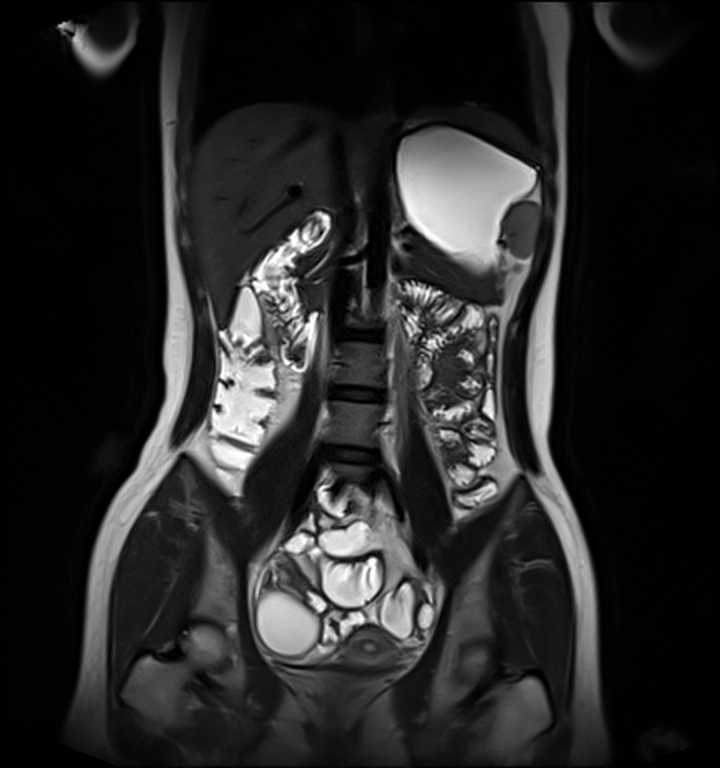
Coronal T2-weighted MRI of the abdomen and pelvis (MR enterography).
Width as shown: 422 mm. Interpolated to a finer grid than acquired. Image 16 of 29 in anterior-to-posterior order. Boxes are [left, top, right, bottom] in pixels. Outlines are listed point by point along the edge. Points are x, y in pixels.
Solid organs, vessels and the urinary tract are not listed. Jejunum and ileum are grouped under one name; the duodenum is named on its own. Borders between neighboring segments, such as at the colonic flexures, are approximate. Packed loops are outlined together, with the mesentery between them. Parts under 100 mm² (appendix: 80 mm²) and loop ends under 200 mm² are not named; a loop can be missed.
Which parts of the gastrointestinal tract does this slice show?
Seen on this image: the stomach on the left side, the duodenum on both sides, the small intestine on both sides, the ascending colon on the right side, the transverse colon on both sides and the sigmoid colon.
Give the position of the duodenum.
Outline 316,208 325,208 333,216 329,239 309,255 300,255 291,270 291,279 301,290 305,317 310,310 319,310 313,365 309,371 300,371 280,365 276,357 278,336 262,296 256,295 250,285 250,274 260,256; box [394, 278, 443, 309].
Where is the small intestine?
Outline 274,554 283,554 286,558 293,556 315,591 332,606 365,610 365,625 350,633 335,649 318,651 316,638 320,637 320,618 306,605 306,594 290,587 290,574 283,565 277,568 277,587 272,587 268,560; outline 326,464 333,464 337,470 334,492 353,484 347,511 359,512 369,524 369,545 351,557 322,553 312,561 303,553 286,553 282,540 308,510 315,510 316,516 320,513 314,480; outline 444,294 451,294 464,306 471,302 483,310 485,349 471,369 484,384 493,380 497,394 497,459 477,472 471,487 454,487 444,475 444,464 465,460 466,450 463,445 450,449 440,443 436,426 455,428 460,422 434,419 420,409 418,390 410,381 410,366 422,342 408,339 404,329 406,316 400,313 402,308 409,308 412,314 419,310 421,323 428,330 449,326 455,317 436,323 436,318 428,315 430,306, not counting the area inside outline 462,334 471,342 471,349 462,345 453,352 453,357 465,362 467,367 463,377 455,382 457,391 452,391 445,383 436,383 434,360.
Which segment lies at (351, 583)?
Sigmoid colon.
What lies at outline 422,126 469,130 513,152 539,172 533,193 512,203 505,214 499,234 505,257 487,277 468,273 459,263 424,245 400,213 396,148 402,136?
Stomach.